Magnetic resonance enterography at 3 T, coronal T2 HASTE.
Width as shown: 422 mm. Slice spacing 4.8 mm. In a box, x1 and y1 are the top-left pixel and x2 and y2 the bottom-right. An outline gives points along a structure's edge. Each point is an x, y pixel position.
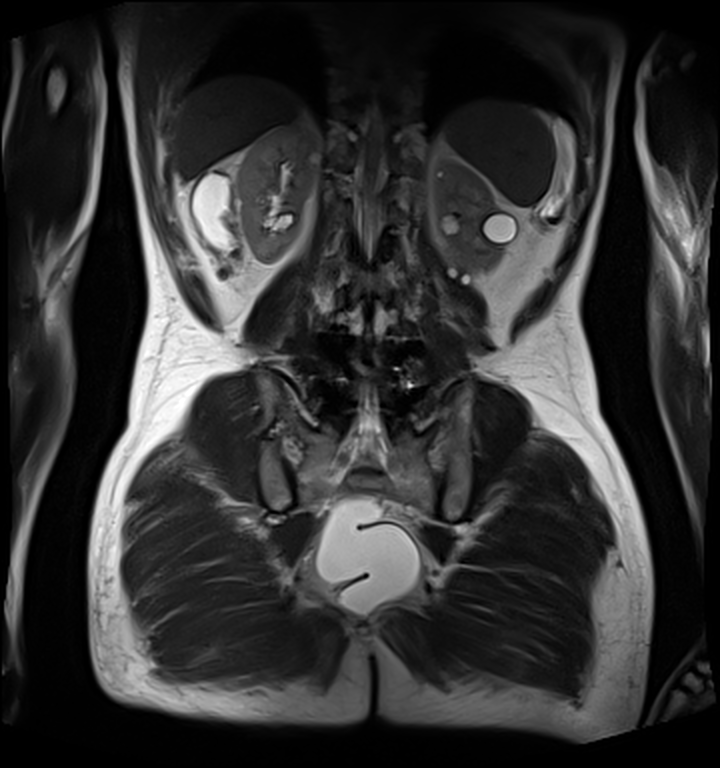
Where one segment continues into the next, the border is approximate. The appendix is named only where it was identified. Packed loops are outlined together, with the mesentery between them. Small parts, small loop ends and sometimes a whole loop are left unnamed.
{"ascending colon": "box x1=188 y1=168 x2=243 y2=277", "descending colon": "outline 556,120 567,120 575,130 577,169 573,193 563,200 563,219 555,227 546,229 534,219 534,214 548,199 554,183 556,142 550,126", "rectum": "box x1=312 y1=496 x2=423 y2=617"}